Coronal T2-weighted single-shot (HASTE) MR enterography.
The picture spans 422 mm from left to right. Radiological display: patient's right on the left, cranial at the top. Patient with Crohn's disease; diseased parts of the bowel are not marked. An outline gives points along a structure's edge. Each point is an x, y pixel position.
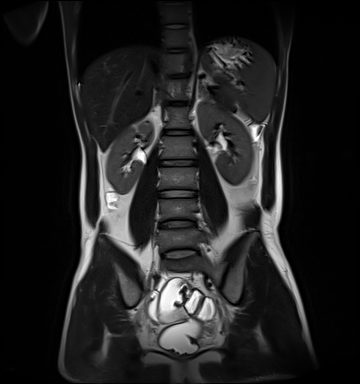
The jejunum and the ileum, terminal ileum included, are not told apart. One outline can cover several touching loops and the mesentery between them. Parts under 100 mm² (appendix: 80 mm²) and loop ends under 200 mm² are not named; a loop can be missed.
{"stomach": "outline 229,38 236,38 242,44 249,46 253,51 254,62 243,73 240,80 231,79 219,67 214,66 210,56 206,53 213,43", "small intestine": "outline 162,274 165,274 167,279 157,294 157,320 153,320 148,315 147,307 150,300 150,295", "ascending colon": "outline 109,185 113,188 117,195 116,208 114,209 110,209 106,205 104,198 105,188", "descending colon": "outline 246,119 251,119 254,123 262,126 260,139 257,143 254,142 250,136 248,128 244,122", "sigmoid colon": "outline 187,281 193,287 199,289 206,296 213,299 216,310 211,320 202,322 185,311 180,300 182,296 180,293 177,293", "rectum": "outline 173,277 180,277 186,281 176,293 181,296 179,300 184,310 181,318 192,316 202,324 202,330 197,339 199,348 188,355 178,355 161,348 157,343 157,337 161,330 180,320 163,322 158,316 159,292 163,285"}